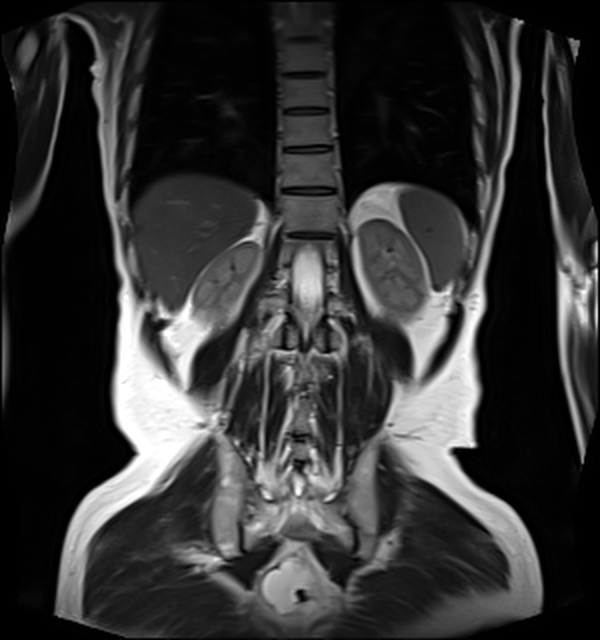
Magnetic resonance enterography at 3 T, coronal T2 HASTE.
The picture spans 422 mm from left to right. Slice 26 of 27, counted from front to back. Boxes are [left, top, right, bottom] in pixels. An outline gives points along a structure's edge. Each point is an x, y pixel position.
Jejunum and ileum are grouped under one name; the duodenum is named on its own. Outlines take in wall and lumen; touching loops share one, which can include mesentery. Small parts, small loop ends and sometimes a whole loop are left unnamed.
The stomach is seen at box [358, 182, 401, 207].
The rectum lies at box [258, 554, 319, 619].